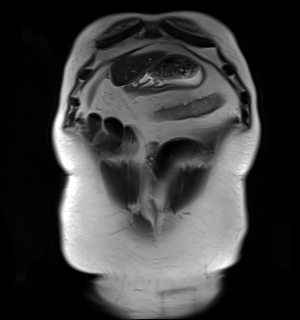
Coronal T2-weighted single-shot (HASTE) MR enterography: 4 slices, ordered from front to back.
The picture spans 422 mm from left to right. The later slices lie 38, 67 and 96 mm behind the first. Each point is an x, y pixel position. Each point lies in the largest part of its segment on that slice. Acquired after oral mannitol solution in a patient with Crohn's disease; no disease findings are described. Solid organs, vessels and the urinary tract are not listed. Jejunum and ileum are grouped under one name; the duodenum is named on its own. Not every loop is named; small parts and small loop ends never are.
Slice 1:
Stomach (176, 72), small bowel (133, 146), transverse colon (197, 108), sigmoid colon (179, 146).
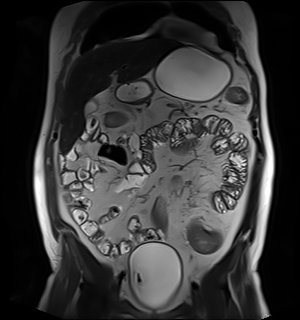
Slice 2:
Stomach (188, 73), small bowel (237, 158), transverse colon (112, 119), descending colon (246, 101), sigmoid colon (202, 241).
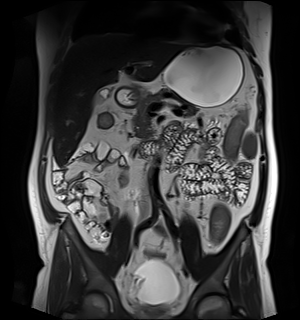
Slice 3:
Stomach (206, 76), duodenum (146, 150), small bowel (240, 194), ascending colon (105, 120), descending colon (232, 139), sigmoid colon (216, 235).
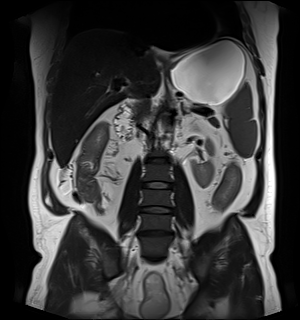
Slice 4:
Stomach (210, 75), duodenum (123, 122), small bowel (62, 188), cecum (83, 195), ascending colon (88, 163), descending colon (227, 192), sigmoid colon (152, 274), rectum (155, 305).
Course from stomach to rectum: stomach on slices 1, 2, 3 and 4; duodenum on slices 3 and 4; small bowel on slices 1, 2, 3 and 4; cecum on slice 4; ascending colon on slices 3 and 4; transverse colon on slices 1 and 2; descending colon on slices 2, 3 and 4; sigmoid colon on slices 1, 2, 3 and 4; rectum on slice 4.